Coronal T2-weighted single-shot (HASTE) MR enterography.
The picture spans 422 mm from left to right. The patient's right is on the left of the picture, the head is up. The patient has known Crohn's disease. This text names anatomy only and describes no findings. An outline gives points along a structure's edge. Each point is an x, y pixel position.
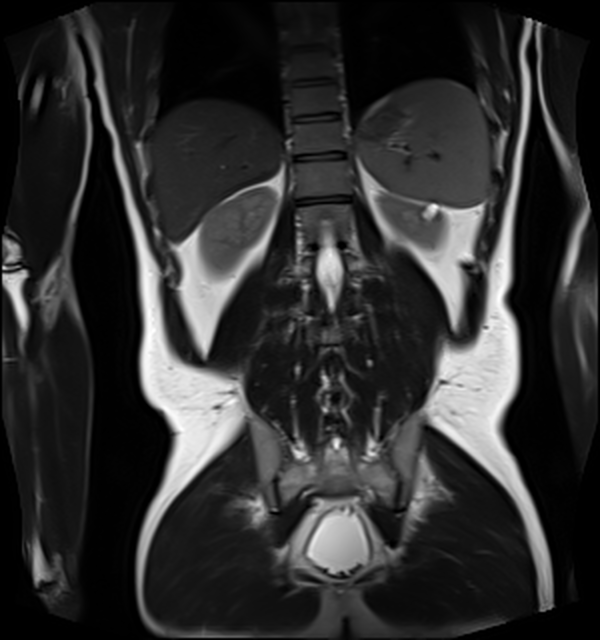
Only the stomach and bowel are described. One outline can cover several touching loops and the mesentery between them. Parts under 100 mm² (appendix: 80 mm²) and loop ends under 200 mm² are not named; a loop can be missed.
Rectum: outline 340,506 351,506 363,518 373,540 371,561 351,579 328,577 302,555 304,542 316,520 326,510.